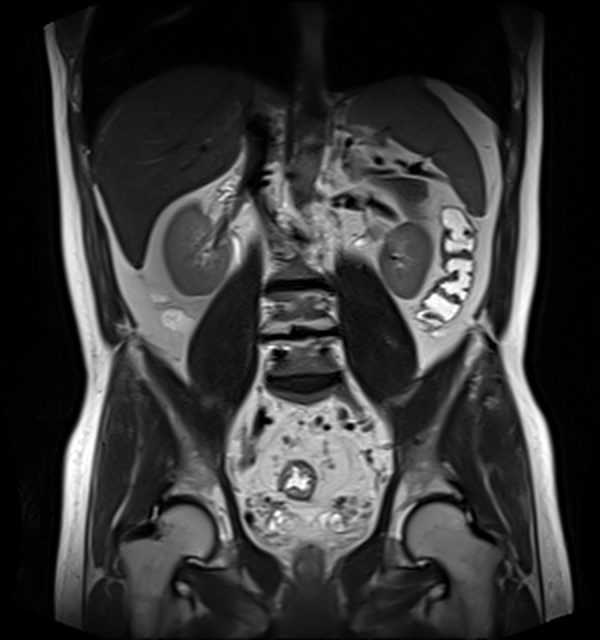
MR enterography, coronal T2-weighted HASTE.
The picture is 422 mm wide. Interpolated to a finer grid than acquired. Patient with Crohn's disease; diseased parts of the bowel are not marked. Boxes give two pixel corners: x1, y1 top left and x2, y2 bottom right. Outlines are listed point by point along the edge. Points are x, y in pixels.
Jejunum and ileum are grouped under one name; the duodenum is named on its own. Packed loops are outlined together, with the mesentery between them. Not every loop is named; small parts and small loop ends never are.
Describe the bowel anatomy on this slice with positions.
The duodenum is seen at box x1=216 y1=176 x2=241 y2=213.
Cecum: box x1=160 y1=304 x2=193 y2=329.
The descending colon occupies outline 442,206 457,206 465,212 477,230 477,247 473,252 475,273 469,297 463,302 461,311 443,326 441,333 432,337 418,327 414,314 420,300 444,275 440,255 442,226 438,219.
The sigmoid colon is seen at box x1=278 y1=460 x2=317 y2=501.
The rectum is seen at box x1=290 y1=546 x2=325 y2=585.